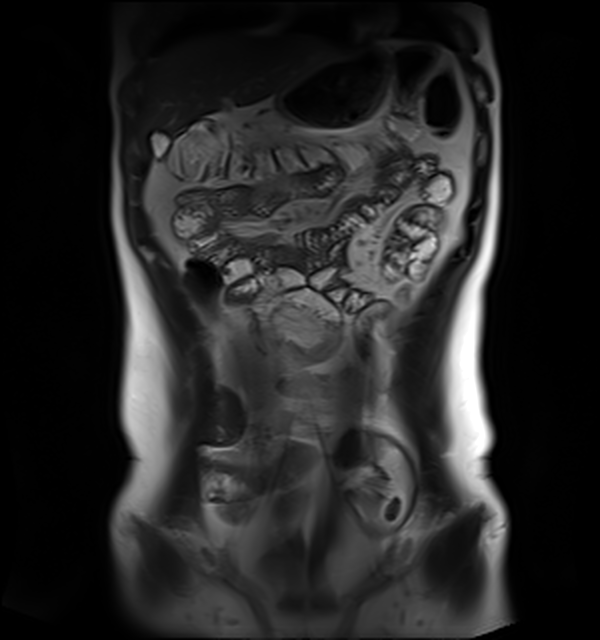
MR enterography, coronal T2-weighted HASTE.
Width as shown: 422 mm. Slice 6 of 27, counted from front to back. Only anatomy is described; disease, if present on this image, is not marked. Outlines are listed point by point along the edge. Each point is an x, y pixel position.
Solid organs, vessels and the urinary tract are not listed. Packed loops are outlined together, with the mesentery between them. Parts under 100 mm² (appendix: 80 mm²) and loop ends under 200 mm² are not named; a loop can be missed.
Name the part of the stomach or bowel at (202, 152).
Transverse colon.
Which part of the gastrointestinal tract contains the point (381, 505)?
Sigmoid colon.
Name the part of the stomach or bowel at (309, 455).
Small intestine (jejunum and ileum).
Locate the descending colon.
Outline 448,62 453,64 455,83 461,92 463,113 453,135 445,141 436,141 430,137 424,125 422,90 432,76 443,70.
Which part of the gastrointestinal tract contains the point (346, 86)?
Stomach.
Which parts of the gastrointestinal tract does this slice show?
The slice passes through the stomach, the small intestine (jejunum and ileum) on both sides of the midline, the transverse colon on both sides of the midline, the descending colon on the patient's left and the sigmoid colon on the patient's left.